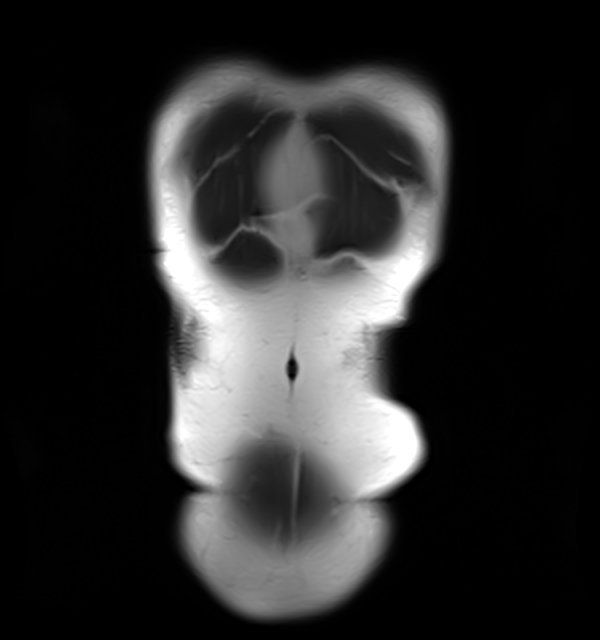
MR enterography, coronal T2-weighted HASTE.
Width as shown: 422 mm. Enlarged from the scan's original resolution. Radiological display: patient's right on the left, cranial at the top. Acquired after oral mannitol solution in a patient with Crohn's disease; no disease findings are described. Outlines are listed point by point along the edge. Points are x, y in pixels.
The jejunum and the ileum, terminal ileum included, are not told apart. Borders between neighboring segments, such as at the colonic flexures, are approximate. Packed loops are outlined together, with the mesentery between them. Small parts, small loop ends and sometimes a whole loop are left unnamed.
None of the segments from stomach to rectum is seen here.